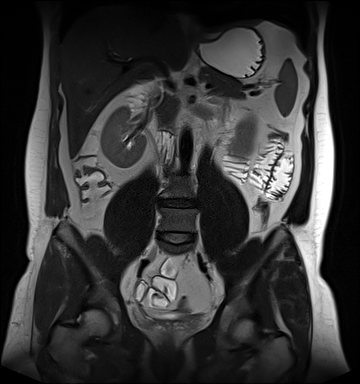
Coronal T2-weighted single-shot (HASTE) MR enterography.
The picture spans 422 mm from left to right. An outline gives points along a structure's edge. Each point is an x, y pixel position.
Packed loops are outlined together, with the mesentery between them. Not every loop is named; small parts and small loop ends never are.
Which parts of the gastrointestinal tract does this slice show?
Seen on this image: the stomach on the patient's left, the duodenum, the small intestine on both sides of the midline, the ascending colon on the patient's right, the descending colon on the patient's left, the sigmoid colon and the rectum.
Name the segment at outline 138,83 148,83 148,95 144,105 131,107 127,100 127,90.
Duodenum.
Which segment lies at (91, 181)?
Ascending colon.
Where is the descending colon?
Outline 259,197 270,203 269,215 267,222 264,224 262,223 261,214 253,209.
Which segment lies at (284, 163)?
Small intestine.
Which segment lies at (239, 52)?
Stomach.